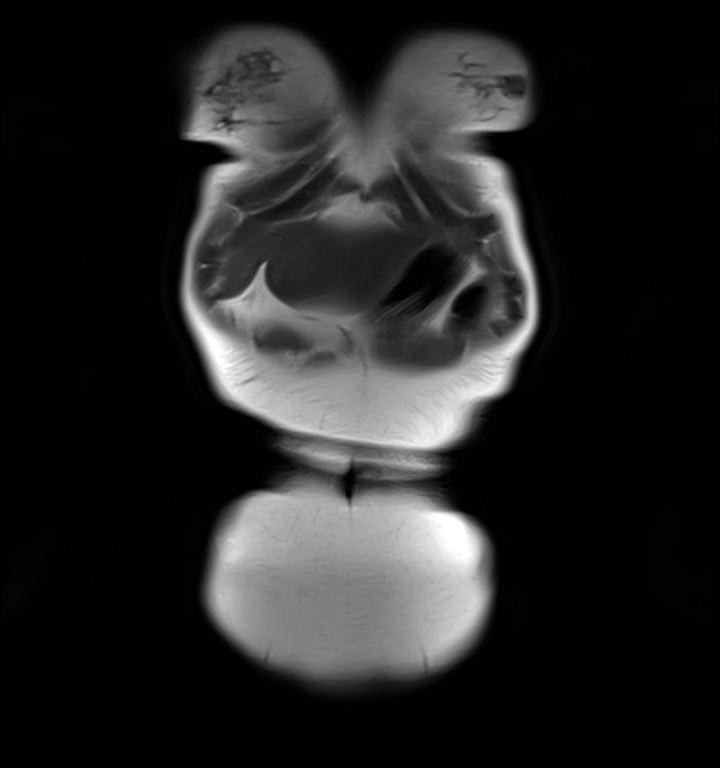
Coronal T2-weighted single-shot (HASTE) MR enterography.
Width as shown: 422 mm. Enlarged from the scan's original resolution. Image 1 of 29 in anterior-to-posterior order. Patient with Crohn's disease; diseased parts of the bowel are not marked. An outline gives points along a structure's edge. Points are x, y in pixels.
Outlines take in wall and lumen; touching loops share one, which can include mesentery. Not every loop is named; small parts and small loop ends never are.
This slice shows the stomach and the transverse colon on the patient's left.
Bowel segments:
- Stomach: outline 438,242 455,244 467,256 469,267 445,294 435,315 419,329 360,329 360,316 378,307 378,296 398,279 408,262
- Transverse colon: outline 472,284 489,284 491,297 487,313 477,325 465,331 448,333 444,329 448,304 454,294